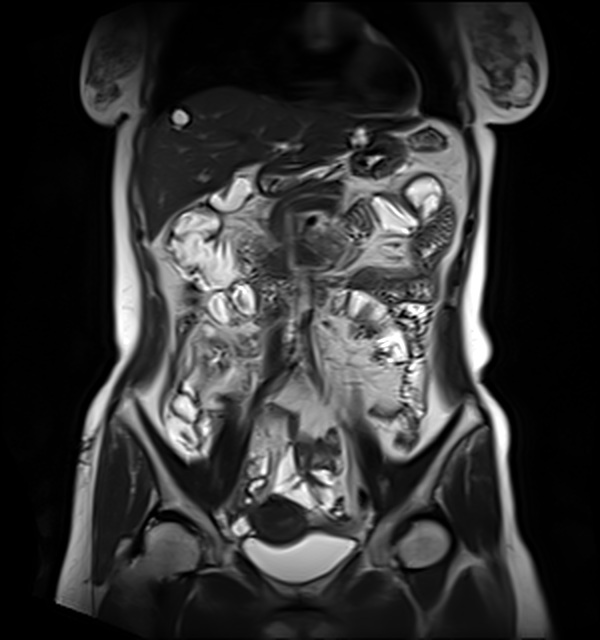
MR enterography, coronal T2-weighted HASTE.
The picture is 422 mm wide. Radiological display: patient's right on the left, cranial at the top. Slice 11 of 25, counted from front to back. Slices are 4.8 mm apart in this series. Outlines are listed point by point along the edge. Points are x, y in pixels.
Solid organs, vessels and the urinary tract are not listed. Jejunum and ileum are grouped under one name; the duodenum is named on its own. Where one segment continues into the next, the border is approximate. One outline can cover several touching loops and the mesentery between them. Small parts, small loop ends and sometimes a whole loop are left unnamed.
Seen on this image: the stomach, the duodenum, the small intestine (jejunum and ileum) on both sides of the midline, the cecum to the right of the midline, the ascending colon to the right of the midline, the transverse colon on both sides of the midline and the sigmoid colon to the left of the midline.
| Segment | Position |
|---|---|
| stomach | outline 372,130 385,130 403,142 405,157 393,173 379,179 348,175 336,177 333,181 308,181 303,185 294,185 277,197 266,197 258,191 256,174 266,166 313,168 333,164 350,150 367,146 370,143 368,134 |
| duodenum | outline 266,282 293,282 297,291 285,299 258,299 254,292; outline 358,198 365,198 371,206 373,229 367,235 354,229 353,245 342,255 338,251 340,240 336,237 336,226 346,215 346,208 |
| small intestine (jejunum and ileum) | outline 248,234 259,236 269,250 267,269 273,279 262,283 253,295 271,305 237,325 215,324 215,337 227,344 229,367 223,373 210,373 197,394 201,409 213,412 213,429 205,442 204,453 198,449 200,438 194,430 170,411 172,400 178,382 188,373 192,363 192,342 196,336 194,330 190,330 195,330 200,325 200,318 206,315 206,310 198,306 212,292 227,290 238,277 238,244; outline 262,454 269,454 271,460 267,485 255,503 242,505 244,488 248,483 244,468 250,458; outline 330,428 335,428 339,436 343,471 333,486 335,501 327,513 319,509 308,511 276,495 272,491 274,472 286,446 290,442 313,444 321,440; outline 444,200 453,204 455,231 447,253 437,266 437,297 431,323 423,336 425,361 429,366 425,415 413,431 396,431 389,425 380,425 378,418 402,413 400,388 404,385 404,370 410,365 410,358 403,365 389,367 374,363 370,359 374,351 372,340 350,337 352,322 330,311 332,298 326,297 324,290 345,286 348,278 364,266 388,270 411,268 408,244 418,228 438,213 |
| cecum | outline 172,360 175,362 175,389 169,411 193,430 193,449 172,441 164,431 160,417 164,386 172,379 |
| ascending colon | outline 188,284 195,286 195,297 199,300 197,307 203,308 205,315 191,322 176,353 176,326 178,320 190,311 182,307 182,294 |
| transverse colon | outline 204,202 221,214 223,229 219,239 229,240 237,250 237,275 227,285 209,291 200,291 195,283 188,283 176,275 162,253 162,240 176,216; outline 420,172 431,172 439,178 445,199 409,237 384,235 366,198 374,192 397,194 412,176; outline 428,126 435,128 445,136 447,140 445,149 433,153 414,151 408,143 408,138 414,132 |
| sigmoid colon | outline 340,496 343,498 343,507 351,518 341,525 330,521 326,515; outline 418,426 419,439 409,451 398,449 394,445 394,430 413,432 |